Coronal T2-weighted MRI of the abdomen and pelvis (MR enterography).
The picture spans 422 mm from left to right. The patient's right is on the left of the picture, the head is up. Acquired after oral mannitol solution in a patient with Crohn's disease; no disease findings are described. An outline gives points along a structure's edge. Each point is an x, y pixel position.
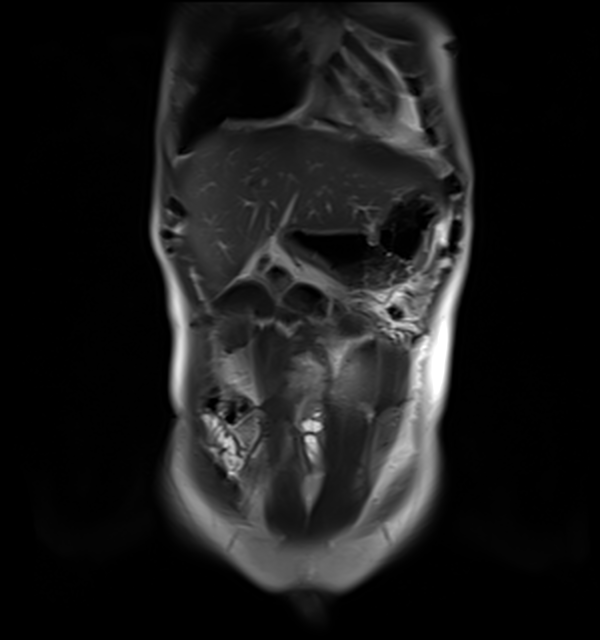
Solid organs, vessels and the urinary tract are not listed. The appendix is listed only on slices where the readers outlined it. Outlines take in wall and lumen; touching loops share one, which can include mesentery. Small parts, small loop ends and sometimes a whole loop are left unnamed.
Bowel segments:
- Stomach: outline 420,188 439,192 445,198 447,211 435,224 429,257 423,267 416,269 403,283 392,285 385,291 359,287 348,289 345,283 323,269 288,253 278,239 278,234 288,224 302,228 361,226 375,230 376,222 390,200
- Small intestine (jejunum and ileum): outline 216,386 220,398 245,396 254,406 263,408 267,416 267,423 263,426 267,440 263,457 252,463 249,471 235,477 224,473 218,458 208,449 202,414 196,411 196,402; outline 244,278 259,280 276,306 286,312 303,314 305,321 301,325 284,325 279,319 260,317 252,313 247,316 255,326 251,343 240,345 226,353 218,334 234,316 218,313 214,300 232,282; outline 306,402 317,402 325,410 323,431 319,434 321,457 311,467 304,459 298,431 298,422 302,419; outline 376,318 381,318 382,320 389,322 389,325 394,328 401,328 402,330 413,332 415,334 415,341 411,345 398,345 397,343 392,343 378,331 378,328 376,327
- Transverse colon: outline 264,254 271,258 272,266 283,266 293,276 294,284 305,282 317,286 327,296 330,304 337,298 343,304 346,314 369,320 371,329 365,335 350,337 342,333 340,322 334,321 331,315 310,317 292,309 284,301 286,290 278,291 266,272 256,267 258,258